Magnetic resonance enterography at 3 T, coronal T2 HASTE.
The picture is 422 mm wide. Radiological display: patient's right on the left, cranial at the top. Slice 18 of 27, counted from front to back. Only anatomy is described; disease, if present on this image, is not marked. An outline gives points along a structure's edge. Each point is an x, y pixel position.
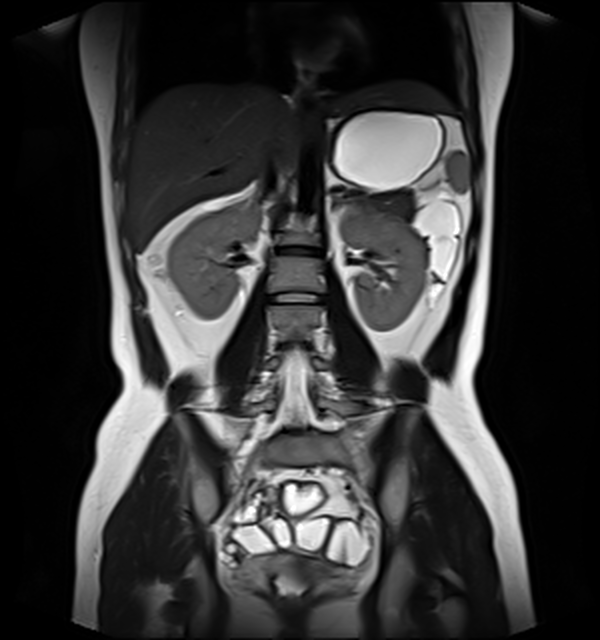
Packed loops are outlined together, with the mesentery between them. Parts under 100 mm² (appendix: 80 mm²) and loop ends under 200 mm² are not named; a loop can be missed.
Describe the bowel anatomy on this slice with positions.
Stomach: outline 370,108 427,112 443,122 445,147 437,163 415,183 395,191 374,193 342,181 330,169 328,158 336,126 344,118.
Small intestine: outline 254,492 263,492 267,503 289,520 289,547 263,555 250,555 230,537 230,514.
Descending colon: outline 440,188 447,190 459,206 461,233 453,271 435,307 428,311 420,307 428,283 426,244 412,229 412,218 418,196.
The sigmoid colon occupies outline 284,480 321,482 325,488 325,501 313,515 345,516 371,534 371,553 359,567 330,563 319,553 302,551 292,543 292,516 284,511 278,497 280,482.
The rectum occupies outline 280,554 301,562 305,571 311,574 311,593 295,601 284,601 272,593 268,585 268,576 272,572 268,571 266,564.